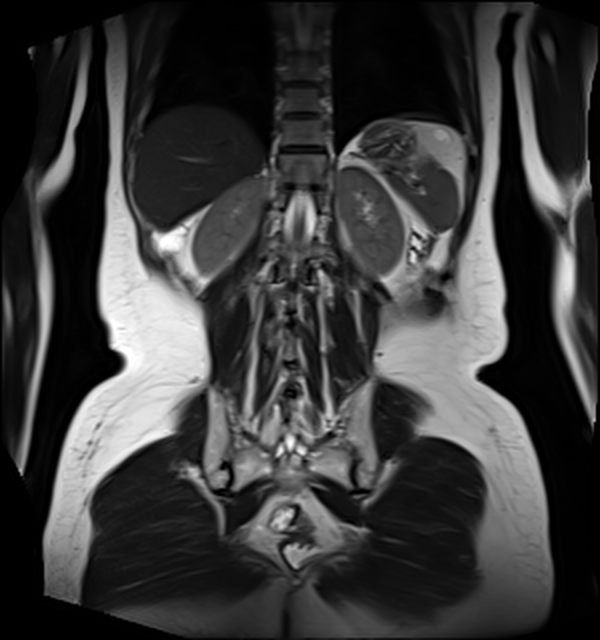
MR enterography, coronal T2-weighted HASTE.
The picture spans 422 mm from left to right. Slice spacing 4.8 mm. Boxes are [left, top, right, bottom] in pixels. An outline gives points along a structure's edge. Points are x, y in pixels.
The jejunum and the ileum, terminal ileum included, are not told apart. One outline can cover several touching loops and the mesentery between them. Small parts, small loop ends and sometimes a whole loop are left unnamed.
Seen on this image: the stomach to the left of the midline, the ascending colon to the right of the midline, the descending colon to the left of the midline and the rectum.
The stomach is seen at box [344, 124, 417, 159].
The ascending colon is seen at outline 186,220 193,220 193,223 181,249 160,249 158,244 162,236.
The descending colon is seen at box [406, 222, 433, 265].
The rectum occupies box [268, 504, 319, 571].